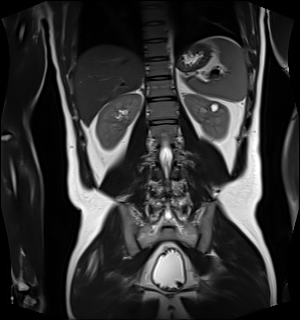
Coronal T2-weighted MRI of the abdomen and pelvis (MR enterography).
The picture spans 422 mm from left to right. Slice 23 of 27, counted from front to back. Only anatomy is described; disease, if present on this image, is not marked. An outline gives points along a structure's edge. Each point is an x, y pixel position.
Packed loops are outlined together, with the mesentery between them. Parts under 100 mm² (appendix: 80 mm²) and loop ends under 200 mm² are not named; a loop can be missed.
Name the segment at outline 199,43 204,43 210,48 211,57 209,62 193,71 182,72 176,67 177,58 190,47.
Stomach.
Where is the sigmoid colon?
Outline 170,247 174,247 175,248 178,249 179,250 179,252 178,252 177,253 176,252 167,253 166,252 166,250.
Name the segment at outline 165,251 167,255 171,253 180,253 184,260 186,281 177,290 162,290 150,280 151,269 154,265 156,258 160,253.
Rectum.
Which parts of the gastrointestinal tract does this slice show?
This slice shows the stomach, the sigmoid colon and the rectum.